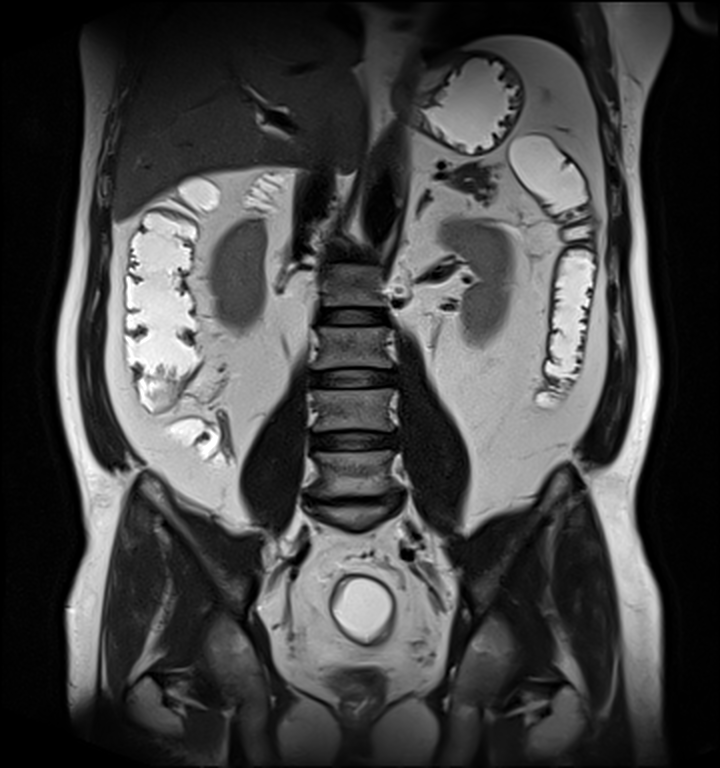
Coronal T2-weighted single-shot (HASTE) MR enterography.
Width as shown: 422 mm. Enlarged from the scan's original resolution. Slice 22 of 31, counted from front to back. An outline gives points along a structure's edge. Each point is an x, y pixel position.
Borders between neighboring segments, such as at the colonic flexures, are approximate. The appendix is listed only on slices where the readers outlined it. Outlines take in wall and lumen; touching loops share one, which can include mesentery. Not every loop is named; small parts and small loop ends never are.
This slice shows the stomach on the left side, the duodenum on the right side, the small bowel on the right side, the appendix on the right side, the cecum on the right side, the ascending colon on the right side, the descending colon on the left side, the sigmoid colon and the rectum.
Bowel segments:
- Stomach: outline 466,50 501,56 523,82 525,105 511,133 495,149 481,155 462,155 446,149 418,133 409,121 406,123 414,96 435,86
- Duodenum: outline 264,172 281,176 281,197 271,213 246,211 238,203 238,196 256,174
- Small bowel: outline 196,414 217,434 215,445 223,454 223,469 200,461 197,453 164,433 164,428 176,418
- Appendix: outline 216,408 229,412 233,449 237,452 235,469 226,465 224,454 218,447 220,428 216,425
- Cecum: outline 130,372 140,376 167,376 185,387 179,390 179,397 169,411 152,415 138,403 130,383
- Ascending colon: outline 192,176 215,182 219,203 211,208 199,235 191,240 195,255 185,283 199,316 199,327 193,335 201,350 201,367 187,385 180,385 167,375 140,375 126,367 120,290 128,267 128,242 140,225 142,214 155,208 176,182 185,182
- Descending colon: outline 522,132 549,134 583,170 597,218 597,269 585,357 577,385 563,407 551,411 536,409 532,392 544,379 550,268 556,263 562,240 554,222 516,183 506,165 504,144
- Sigmoid colon: outline 346,572 375,576 395,596 397,615 393,629 387,641 375,647 360,647 346,639 326,609 326,594
- Rectum: outline 344,666 381,668 385,674 387,697 381,709 361,725 346,721 340,709 340,696 334,695 324,685 324,678 330,670